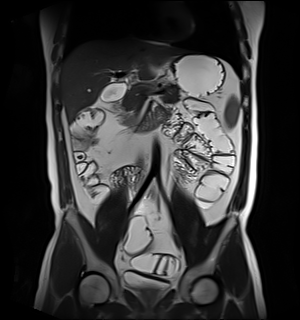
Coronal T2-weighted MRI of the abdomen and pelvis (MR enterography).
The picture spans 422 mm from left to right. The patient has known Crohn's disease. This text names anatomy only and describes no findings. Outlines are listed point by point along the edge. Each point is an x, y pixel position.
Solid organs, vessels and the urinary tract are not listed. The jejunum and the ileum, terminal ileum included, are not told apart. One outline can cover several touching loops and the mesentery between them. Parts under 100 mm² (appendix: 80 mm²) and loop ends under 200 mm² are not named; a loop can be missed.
{"stomach": "outline (191, 53) (212, 56) (222, 63) (225, 70) (225, 78) (222, 85) (216, 91) (204, 98) (194, 98) (188, 96) (182, 91) (176, 84) (170, 68) (170, 64) (173, 60)", "duodenum": "outline (119, 81) (124, 81) (128, 85) (128, 89) (124, 96) (115, 102) (102, 101) (99, 96) (101, 89) (111, 82); outline (158, 103) (173, 106) (173, 110) (168, 119) (162, 126) (159, 125) (147, 132) (136, 132) (135, 130) (138, 127) (151, 119) (151, 113)", "jejunum/ileum": "outline (91, 158) (94, 158) (97, 161) (98, 168) (96, 169) (96, 174) (99, 177) (99, 179) (109, 186) (109, 194) (101, 199) (101, 203) (92, 202) (85, 194) (73, 164) (76, 165) (85, 161) (88, 162); outline (125, 165) (137, 165) (141, 168) (140, 178) (136, 184) (136, 194) (132, 199) (129, 198) (126, 187) (114, 187) (109, 181) (110, 174) (114, 170); outline (174, 107) (178, 109) (185, 121) (189, 122) (194, 127) (194, 130) (207, 143) (211, 152) (209, 167) (201, 171) (195, 181) (185, 184) (178, 182) (176, 178) (178, 173) (172, 160) (173, 152) (180, 147) (170, 137) (162, 132) (162, 127) (171, 116)", "cecum": "outline (73, 151) (84, 152) (85, 158) (80, 160) (77, 163) (75, 163) (72, 156)", "ascending colon": "outline (77, 118) (83, 120) (95, 132) (95, 134) (91, 137) (94, 138) (94, 139) (90, 141) (87, 151) (73, 150) (70, 146) (71, 136) (69, 126)", "transverse colon": "outline (89, 107) (98, 107) (104, 112) (105, 115) (105, 119) (103, 120) (99, 128) (94, 130) (83, 119) (78, 117) (78, 114) (80, 112); outline (186, 97) (207, 101) (213, 106) (214, 110) (192, 114) (184, 107) (182, 103)", "descending colon": "outline (210, 111) (214, 111) (223, 131) (231, 140) (234, 146) (236, 161) (233, 171) (229, 176) (230, 182) (226, 190) (210, 208) (204, 208) (196, 205) (193, 198) (199, 182) (198, 179) (210, 168) (212, 152) (207, 141) (193, 123) (192, 117) (193, 115)", "sigmoid colon": "outline (138, 205) (142, 205) (147, 226) (153, 236) (148, 250) (152, 253) (171, 254) (179, 259) (180, 268) (174, 275) (167, 276) (143, 272) (131, 266) (130, 259) (132, 256) (124, 251) (123, 243) (127, 236) (129, 220)"}